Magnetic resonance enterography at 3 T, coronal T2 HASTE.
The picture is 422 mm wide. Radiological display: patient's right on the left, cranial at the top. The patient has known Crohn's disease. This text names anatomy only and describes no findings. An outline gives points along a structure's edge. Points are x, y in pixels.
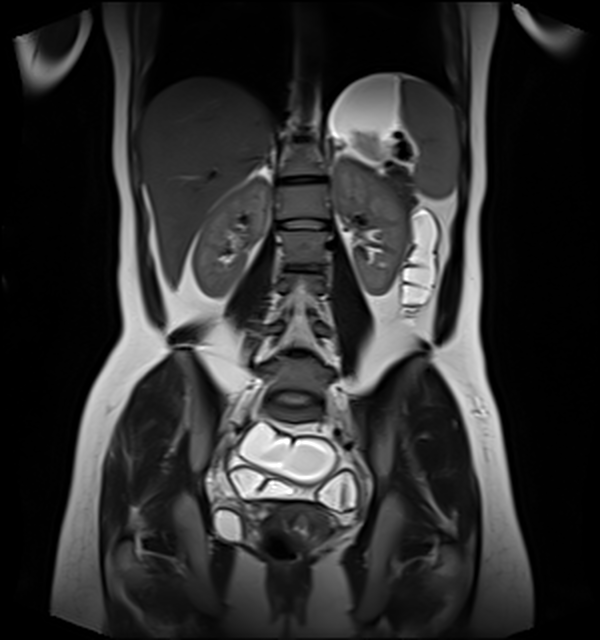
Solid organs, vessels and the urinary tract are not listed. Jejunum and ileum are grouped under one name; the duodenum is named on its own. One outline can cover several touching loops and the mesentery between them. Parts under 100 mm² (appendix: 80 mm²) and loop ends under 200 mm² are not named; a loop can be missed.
The slice passes through the stomach to the left of the midline, the descending colon to the left of the midline, the sigmoid colon on both sides of the midline and the rectum.
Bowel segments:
- Stomach: outline (382, 70) (395, 72) (401, 78) (401, 129) (385, 155) (378, 153) (373, 139) (360, 139) (357, 147) (369, 158) (364, 161) (330, 137) (326, 129) (326, 112) (336, 94) (348, 82)
- Descending colon: outline (422, 206) (435, 214) (441, 226) (437, 248) (439, 269) (429, 301) (408, 323) (398, 315) (398, 286) (400, 272) (412, 245) (410, 214)
- Sigmoid colon: outline (260, 420) (292, 436) (327, 438) (339, 454) (335, 471) (349, 468) (357, 476) (357, 507) (347, 513) (330, 511) (316, 501) (315, 487) (301, 485) (295, 486) (297, 495) (293, 499) (281, 495) (269, 501) (240, 499) (228, 481) (228, 472) (246, 463) (236, 448) (244, 432)
- Rectum: outline (272, 534) (285, 534) (297, 540) (303, 544) (303, 553) (299, 557) (276, 557) (264, 547) (264, 540)